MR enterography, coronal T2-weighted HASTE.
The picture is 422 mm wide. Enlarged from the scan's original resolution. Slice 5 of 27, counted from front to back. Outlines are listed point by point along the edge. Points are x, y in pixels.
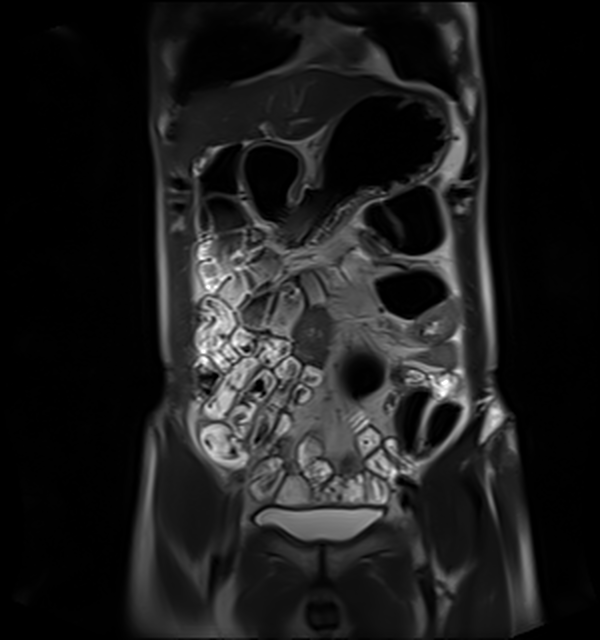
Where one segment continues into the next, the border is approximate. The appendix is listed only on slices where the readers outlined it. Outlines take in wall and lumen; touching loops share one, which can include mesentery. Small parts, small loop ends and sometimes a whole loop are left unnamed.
This slice shows the stomach on both sides of the midline, the small intestine on both sides of the midline, the transverse colon on both sides of the midline and the sigmoid colon.
Stomach and bowel:
- Stomach: outline 380,84 419,88 447,100 451,143 443,163 433,175 407,187 392,187 385,195 362,205 339,231 328,235 323,243 303,251 288,251 280,247 268,224 254,213 248,192 244,191 240,177 242,150 256,142 281,142 293,146 305,164 301,179 311,184 318,177 318,166 308,151 308,144 322,135 328,122 346,104
- Small intestine: outline 206,294 215,294 227,302 237,312 237,319 246,332 273,334 276,338 283,336 288,342 294,339 292,326 312,306 325,306 329,310 333,335 325,346 325,377 307,403 293,408 291,433 299,440 306,432 315,432 323,440 325,455 332,462 339,462 344,456 354,453 350,418 356,412 363,412 384,436 395,440 395,445 411,464 411,473 397,482 383,505 312,505 301,509 280,509 271,503 260,503 248,493 252,466 258,459 255,455 245,468 245,479 241,483 234,483 225,469 206,457 196,439 196,426 202,418 192,399 196,389 196,374 192,371 196,353 192,332 196,325 196,304; outline 450,298 461,298 467,304 465,325 456,329 453,337 445,340 457,344 457,365 453,368 453,375 461,378 459,387 449,397 438,399 432,395 429,387 421,383 408,383 404,379 405,393 400,395 398,386 392,379 396,358 403,358 408,352 421,352 428,346 440,343 420,343 410,333 414,320 437,310
- Transverse colon: outline 234,142 241,146 239,177 243,189 239,197 253,223 265,232 265,245 279,254 280,282 302,268 333,262 346,248 355,244 356,232 362,225 362,206 400,188 423,182 434,174 439,176 435,191 445,220 445,241 439,249 427,255 392,257 375,265 368,263 351,279 338,281 327,290 325,301 303,310 289,330 293,336 291,341 273,333 250,333 244,329 237,309 204,289 196,269 196,244 200,239 198,176 216,150
- Sigmoid colon: outline 354,346 373,350 385,364 383,389 365,401 352,401 334,383 334,366; outline 414,268 429,268 443,276 449,282 449,293 423,315 398,319 378,299 374,280 380,274; outline 410,384 425,386 431,392 434,404 438,400 457,400 463,406 461,419 453,433 429,459 413,463 398,447 394,420 390,415 396,398 403,396